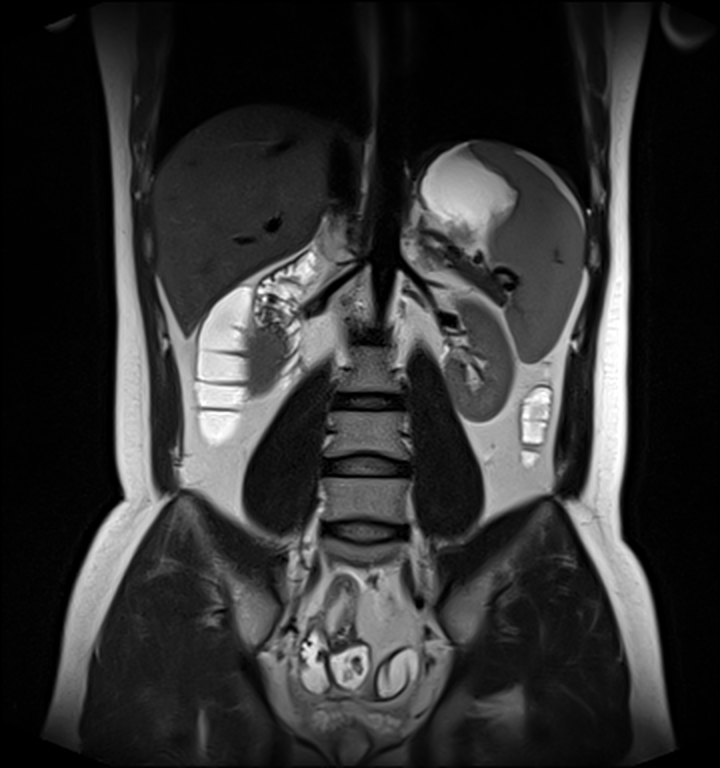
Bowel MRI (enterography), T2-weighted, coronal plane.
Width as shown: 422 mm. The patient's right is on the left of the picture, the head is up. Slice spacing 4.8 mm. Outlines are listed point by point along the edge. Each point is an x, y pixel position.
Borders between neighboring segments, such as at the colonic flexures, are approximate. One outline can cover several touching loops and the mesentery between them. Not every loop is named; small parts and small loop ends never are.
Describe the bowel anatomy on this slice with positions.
Seen on this image: the stomach on the left side, the duodenum on the right side, the small intestine (jejunum and ileum), the ascending colon on the right side, the descending colon on the left side, the sigmoid colon and the rectum.
The stomach occupies outline (456, 144) (469, 146) (519, 190) (515, 211) (485, 239) (472, 239) (442, 227) (418, 199) (418, 180) (426, 164) (444, 148).
The duodenum lies at outline (306, 248) (311, 248) (314, 256) (319, 254) (319, 265) (307, 282) (303, 295) (293, 304) (293, 315) (301, 324) (301, 343) (289, 381) (282, 385) (280, 370) (286, 359) (286, 338) (275, 327) (254, 327) (254, 288) (262, 276) (289, 262).
The small intestine (jejunum and ileum) lies at outline (340, 574) (353, 576) (361, 586) (355, 596) (353, 617) (355, 637) (369, 648) (369, 671) (365, 683) (355, 691) (332, 685) (327, 693) (314, 695) (302, 687) (298, 677) (300, 642) (310, 629) (310, 620) (322, 611) (326, 592).
The ascending colon lies at outline (236, 286) (253, 288) (247, 340) (251, 393) (241, 408) (241, 421) (231, 439) (221, 445) (208, 445) (196, 425) (194, 338) (212, 304).
The descending colon is seen at outline (544, 380) (551, 382) (553, 388) (549, 429) (537, 463) (524, 467) (518, 459) (518, 402) (534, 384).
Sigmoid colon: outline (400, 646) (411, 646) (419, 652) (419, 675) (397, 697) (380, 701) (372, 695) (374, 670).
The rectum is seen at outline (352, 722) (369, 732) (373, 745) (363, 759) (342, 763) (334, 755) (334, 742) (338, 730).